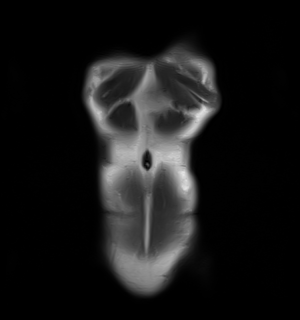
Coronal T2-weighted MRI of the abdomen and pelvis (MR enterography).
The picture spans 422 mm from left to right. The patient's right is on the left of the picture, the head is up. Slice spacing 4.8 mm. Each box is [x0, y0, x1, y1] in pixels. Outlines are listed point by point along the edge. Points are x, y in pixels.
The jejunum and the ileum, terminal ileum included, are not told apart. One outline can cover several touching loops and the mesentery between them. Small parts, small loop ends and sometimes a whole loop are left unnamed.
No stomach, small bowel, colon or rectum is identified on this slice.